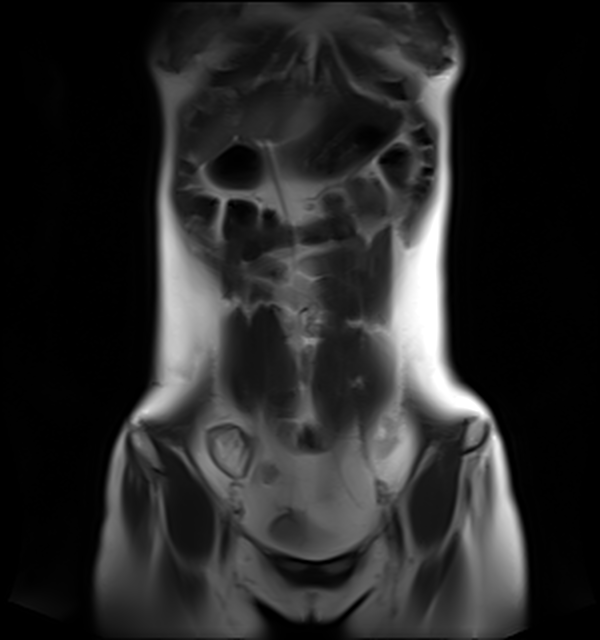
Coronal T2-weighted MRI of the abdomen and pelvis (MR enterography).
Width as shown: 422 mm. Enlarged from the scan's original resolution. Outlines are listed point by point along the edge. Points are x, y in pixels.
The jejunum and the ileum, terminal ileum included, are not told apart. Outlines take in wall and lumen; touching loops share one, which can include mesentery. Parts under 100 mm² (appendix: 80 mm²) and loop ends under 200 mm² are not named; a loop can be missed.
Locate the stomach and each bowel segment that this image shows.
The slice passes through the stomach on both sides of the midline, the small intestine (jejunum and ileum) and the transverse colon on both sides of the midline.
The stomach appears in 2 parts: outline 232,144 255,146 267,158 263,179 251,189 222,187 214,183 206,173 208,164; outline 356,102 377,102 399,112 401,127 369,159 349,173 329,179 304,179 282,173 272,155 274,148 301,142.
The small intestine (jejunum and ileum) appears in 2 parts: outline 214,424 237,424 253,440 253,461 245,477 224,473 208,455 206,430; outline 304,428 309,428 317,438 321,446 317,451 302,451 296,445 296,436.
The transverse colon appears in 4 parts: outline 202,196 213,196 219,200 219,211 213,221 206,221 198,213 196,202; outline 326,196 341,198 339,213 351,224 351,231 343,237 330,237 321,243 304,243 296,237 285,247 246,259 234,253 222,235 224,206 232,198 249,200 260,210 271,208 286,226 297,230 330,215 324,205; outline 354,180 377,182 383,188 383,207 379,213 364,213 356,205 350,191; outline 394,144 403,144 411,152 411,169 401,187 390,185 378,165 380,154.